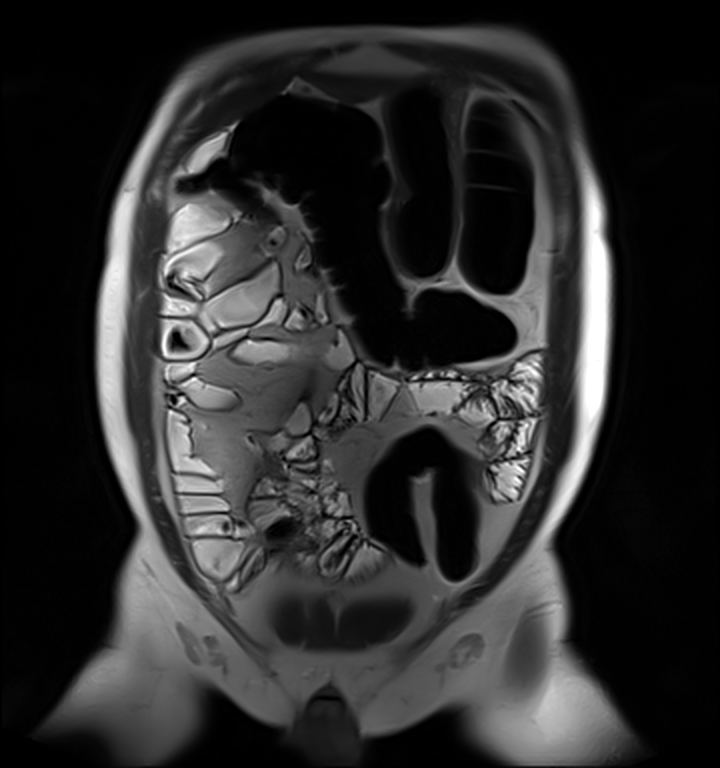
Bowel MRI (enterography), T2-weighted, coronal plane.
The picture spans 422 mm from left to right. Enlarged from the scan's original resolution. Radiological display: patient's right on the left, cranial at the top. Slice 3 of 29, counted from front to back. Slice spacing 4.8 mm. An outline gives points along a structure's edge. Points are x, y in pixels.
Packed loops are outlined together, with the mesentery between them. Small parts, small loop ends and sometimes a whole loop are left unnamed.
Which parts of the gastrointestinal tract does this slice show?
This slice shows the stomach to the left of the midline, the small intestine on both sides of the midline, the transverse colon on both sides of the midline and the sigmoid colon.
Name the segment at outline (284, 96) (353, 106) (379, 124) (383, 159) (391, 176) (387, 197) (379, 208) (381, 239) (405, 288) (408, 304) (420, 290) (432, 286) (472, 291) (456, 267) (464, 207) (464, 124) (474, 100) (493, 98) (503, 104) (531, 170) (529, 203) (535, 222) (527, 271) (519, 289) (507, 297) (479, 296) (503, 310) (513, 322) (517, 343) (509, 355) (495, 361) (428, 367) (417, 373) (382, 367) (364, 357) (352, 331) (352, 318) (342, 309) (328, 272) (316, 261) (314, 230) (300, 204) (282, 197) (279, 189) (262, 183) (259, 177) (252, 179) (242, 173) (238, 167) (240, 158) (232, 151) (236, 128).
Transverse colon.
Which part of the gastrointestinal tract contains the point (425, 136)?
Stomach.
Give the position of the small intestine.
Outline (220, 154) (233, 158) (239, 177) (246, 184) (263, 188) (265, 207) (277, 214) (284, 226) (309, 240) (313, 263) (323, 276) (321, 285) (327, 292) (333, 323) (349, 332) (355, 351) (364, 362) (406, 374) (436, 368) (483, 368) (497, 376) (524, 352) (543, 352) (543, 413) (529, 477) (517, 501) (492, 503) (480, 489) (482, 464) (476, 449) (480, 432) (475, 427) (455, 417) (420, 415) (410, 407) (406, 396) (400, 395) (379, 421) (356, 425) (339, 441) (323, 448) (333, 462) (335, 479) (351, 498) (351, 511) (361, 533) (389, 554) (387, 567) (375, 579) (363, 585) (332, 583) (313, 573) (296, 573) (284, 565) (266, 569) (239, 595) (226, 597) (196, 569) (176, 509) (164, 447) (166, 388) (160, 373) (162, 362) (156, 353) (156, 280) (172, 216) (184, 204) (215, 210) (223, 220) (222, 226) (233, 220) (231, 227) (217, 236) (225, 250) (217, 269) (226, 280) (247, 274) (262, 261) (252, 238) (238, 225) (240, 218) (250, 216) (222, 195) (219, 187) (182, 189) (172, 181) (178, 172) (199, 174), excluding the area inside outline (288, 272) (294, 278) (307, 278) (317, 286) (307, 299) (292, 299) (288, 295) and outline (302, 336) (319, 336) (319, 361) (335, 374) (335, 381) (319, 401) (309, 395) (300, 397) (277, 427) (249, 432) (249, 439) (257, 440) (263, 450) (263, 469) (245, 496) (243, 513) (236, 515) (224, 493) (224, 476) (198, 451) (198, 440) (208, 431) (208, 416) (239, 410) (242, 396) (229, 385) (206, 379) (200, 373) (200, 364) (208, 356) (223, 356) (246, 368) (285, 366) (300, 357).
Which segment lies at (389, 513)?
Sigmoid colon.